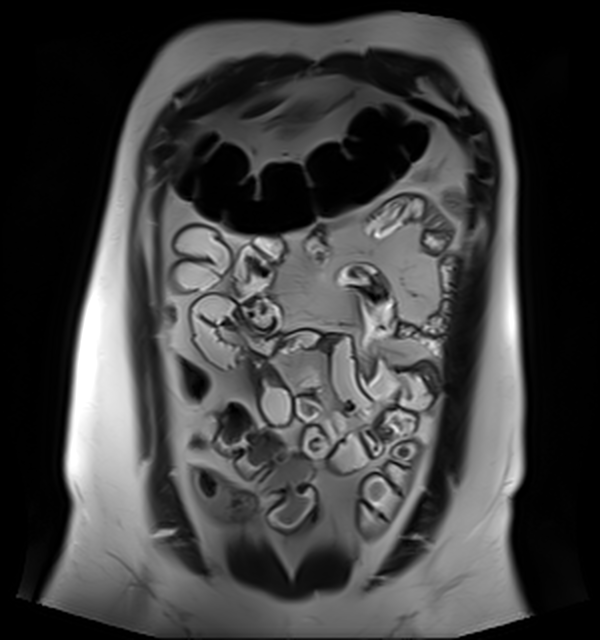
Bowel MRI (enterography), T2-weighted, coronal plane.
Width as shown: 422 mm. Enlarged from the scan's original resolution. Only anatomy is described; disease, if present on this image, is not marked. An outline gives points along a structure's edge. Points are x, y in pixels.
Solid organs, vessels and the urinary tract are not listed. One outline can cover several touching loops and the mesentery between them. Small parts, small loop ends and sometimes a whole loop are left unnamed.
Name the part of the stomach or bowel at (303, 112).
Stomach.
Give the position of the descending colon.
Outline (412, 438) (421, 442) (423, 455) (413, 468) (415, 485) (390, 521) (381, 509) (364, 503) (360, 497) (360, 482) (370, 472) (380, 471) (382, 464) (392, 455) (392, 446).
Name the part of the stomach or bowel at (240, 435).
Sigmoid colon.
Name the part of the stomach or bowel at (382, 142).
Transverse colon.
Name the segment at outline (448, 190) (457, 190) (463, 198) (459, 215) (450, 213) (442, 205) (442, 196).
Small bowel.
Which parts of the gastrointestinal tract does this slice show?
The slice passes through the stomach, the small bowel on both sides, the transverse colon on both sides, the descending colon on the left side and the sigmoid colon on both sides.